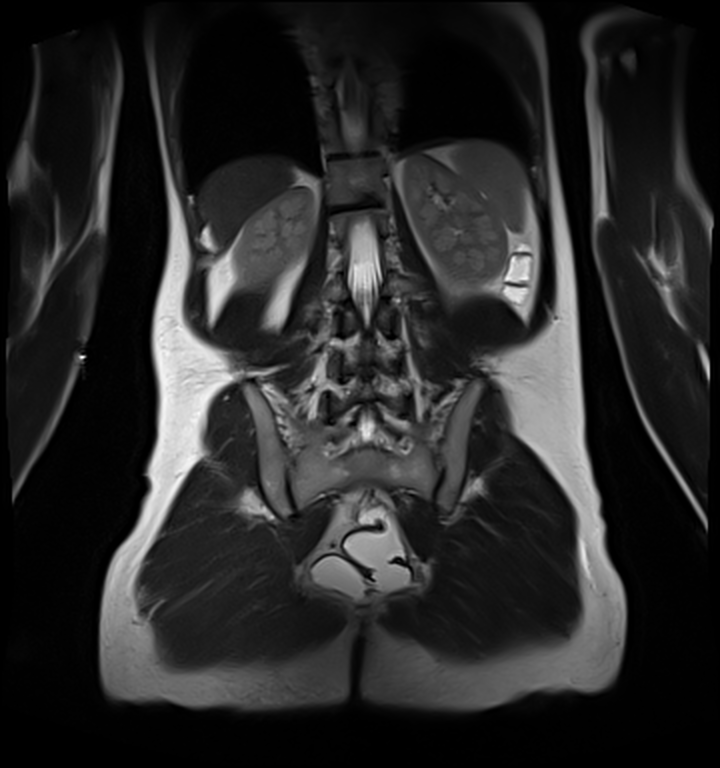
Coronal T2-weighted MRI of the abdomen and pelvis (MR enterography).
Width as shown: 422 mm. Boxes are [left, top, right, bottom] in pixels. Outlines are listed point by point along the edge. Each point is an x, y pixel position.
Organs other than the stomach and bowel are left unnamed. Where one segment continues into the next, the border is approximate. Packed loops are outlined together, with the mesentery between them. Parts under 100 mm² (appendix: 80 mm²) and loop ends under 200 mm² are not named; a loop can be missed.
The slice passes through the descending colon on the left side, the sigmoid colon and the rectum.
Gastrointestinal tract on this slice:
- Descending colon: box [500, 244, 533, 303]
- Sigmoid colon: outline 362,500 385,502 395,514 397,531 384,535 374,531 371,525 358,523 352,512
- Rectum: box [308, 520, 415, 599]